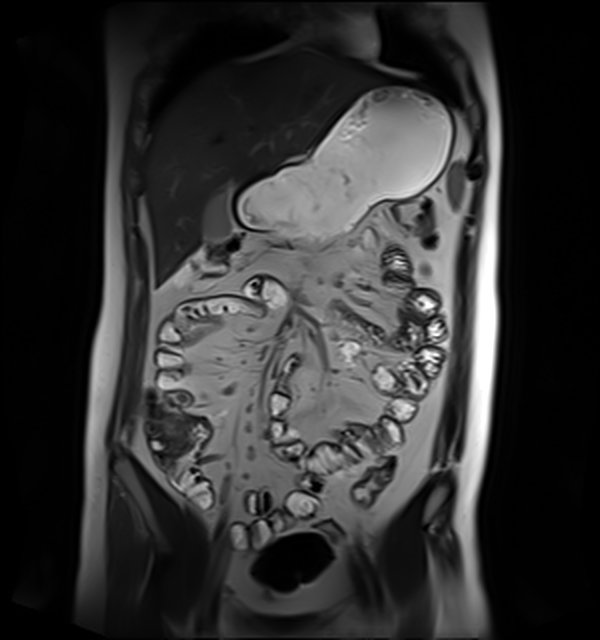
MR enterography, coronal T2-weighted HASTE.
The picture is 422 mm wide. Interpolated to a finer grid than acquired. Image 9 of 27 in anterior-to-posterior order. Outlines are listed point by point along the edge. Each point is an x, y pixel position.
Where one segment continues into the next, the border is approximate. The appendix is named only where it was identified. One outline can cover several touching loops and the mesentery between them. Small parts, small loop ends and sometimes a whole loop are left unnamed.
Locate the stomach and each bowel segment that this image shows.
This slice shows the stomach on both sides of the midline, the small intestine on both sides of the midline, the cecum to the right of the midline, the ascending colon to the right of the midline, the transverse colon on both sides of the midline, the descending colon to the left of the midline and the sigmoid colon.
The stomach is seen at outline 382,84 421,88 441,98 453,112 453,153 443,173 427,189 409,199 378,203 349,231 336,233 327,239 278,239 269,233 248,231 236,223 232,215 232,196 236,188 260,174 273,172 282,164 305,158 336,116 358,94.
The small intestine appears in 3 parts: outline 254,274 269,274 277,278 289,290 289,303 279,309 270,309 263,317 224,313 217,321 198,323 203,337 179,350 189,366 189,371 179,382 187,391 168,391 160,399 162,392 154,385 156,366 152,357 158,324 182,300 237,294 242,284; outline 188,412 205,416 213,426 213,435 203,450 203,455 209,457 201,464 201,471 211,480 215,492 215,503 207,511 198,509 178,493 168,483 162,471 164,464 175,460 178,454 188,449 188,442 184,439 188,433 188,424 178,417; outline 390,246 399,246 409,256 413,268 411,277 416,286 433,288 441,296 447,339 443,346 445,361 439,375 419,402 415,417 403,424 405,441 399,447 383,455 366,457 353,467 328,475 319,494 321,505 311,519 298,519 289,529 276,533 259,551 236,551 226,535 228,526 232,522 249,524 254,519 244,509 244,494 248,490 265,488 269,490 273,503 279,506 286,494 296,487 296,478 302,473 293,463 280,461 264,437 270,421 268,396 274,389 276,374 288,356 297,354 301,363 287,380 291,405 283,417 308,446 324,440 337,442 338,432 350,422 373,424 384,413 390,398 374,387 370,374 374,366 385,364 393,368 410,354 374,345 342,317 340,310 345,308 381,326 386,334 393,334 398,329 398,308 406,290 386,287 382,283 380,267 380,256.
Cecum: outline 148,412 177,416 187,424 187,433 183,438 187,442 187,449 178,453 175,459 164,463 163,469 156,467 152,461 150,446 146,443 144,422 150,419.
The ascending colon lies at outline 148,390 155,392 156,402 168,392 191,392 193,403 183,415 150,413 146,403.
The transverse colon appears in 2 parts: outline 236,234 245,234 247,239 237,253 229,258 229,269 221,277 208,279 203,283 199,279 186,277 184,266 195,266 201,262 206,257 206,246 219,246; outline 422,192 429,199 417,222 415,237 408,235 388,239 375,251 364,251 360,247 362,232 374,221 378,210 394,202 409,200.
The descending colon is seen at outline 430,198 435,202 435,231 439,236 439,243 435,249 424,249 416,232.
The sigmoid colon appears in 2 parts: outline 324,518 333,518 345,530 345,537 333,546 335,559 321,575 309,583 302,583 291,593 276,593 258,585 250,577 250,566 256,554 268,542 278,536 313,530 314,524; outline 390,454 397,456 397,469 393,479 371,507 356,505 350,499 352,484 364,475 366,468 381,464 382,458.